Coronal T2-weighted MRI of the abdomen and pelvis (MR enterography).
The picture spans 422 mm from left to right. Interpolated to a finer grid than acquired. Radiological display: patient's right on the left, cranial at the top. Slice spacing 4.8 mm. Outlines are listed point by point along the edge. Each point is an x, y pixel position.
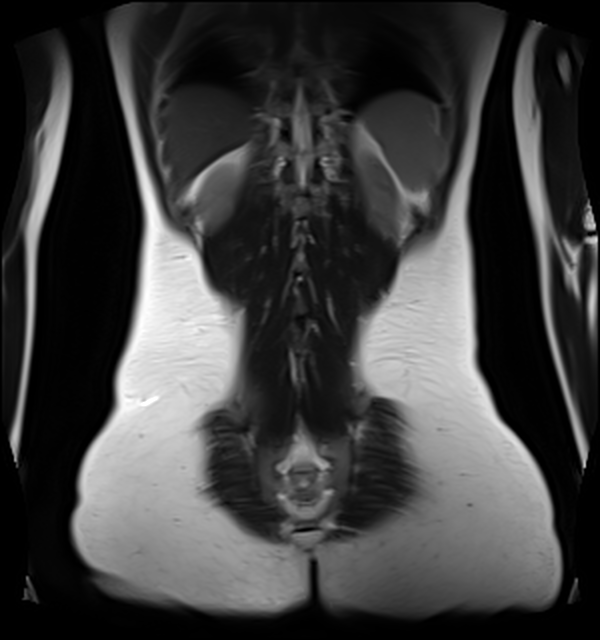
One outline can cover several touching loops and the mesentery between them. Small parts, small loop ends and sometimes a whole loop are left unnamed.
None of the segments from stomach to rectum is seen here.